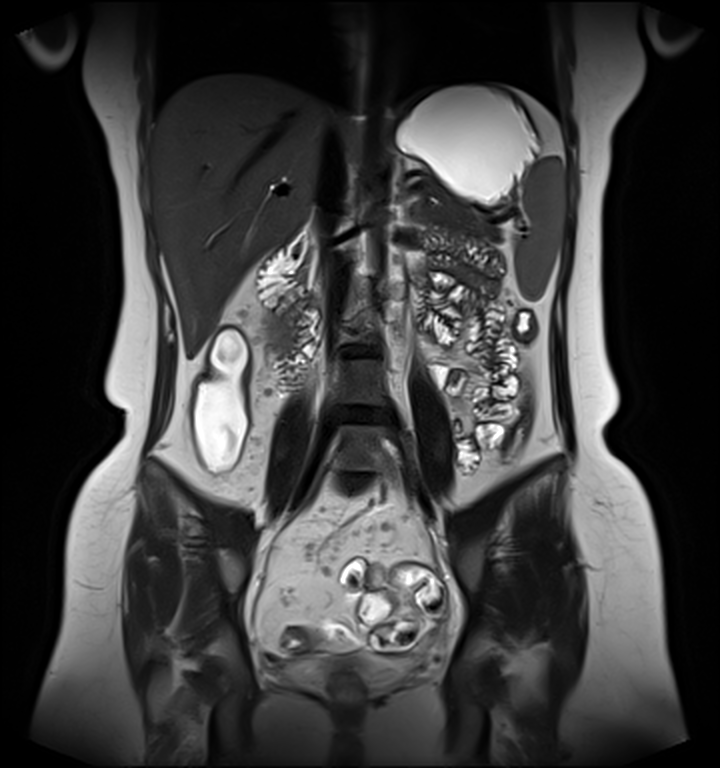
Coronal T2-weighted single-shot (HASTE) MR enterography.
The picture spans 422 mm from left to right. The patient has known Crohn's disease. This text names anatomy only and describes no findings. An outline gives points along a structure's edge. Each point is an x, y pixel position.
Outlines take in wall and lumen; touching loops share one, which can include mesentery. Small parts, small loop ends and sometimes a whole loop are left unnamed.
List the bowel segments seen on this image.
Seen on this image: the stomach to the left of the midline, the duodenum to the right of the midline, the small intestine (jejunum and ileum), the ascending colon to the right of the midline, the transverse colon to the right of the midline, the descending colon to the left of the midline, the sigmoid colon to the right of the midline and the rectum.
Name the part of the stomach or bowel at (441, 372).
Small intestine (jejunum and ileum).
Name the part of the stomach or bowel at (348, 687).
Rectum.
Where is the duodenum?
Outline (302, 226) (309, 228) (309, 241) (295, 279) (309, 292) (311, 301) (323, 308) (319, 322) (323, 341) (303, 383) (289, 399) (280, 399) (274, 387) (274, 362) (294, 345) (294, 338) (285, 319) (258, 303) (252, 276).